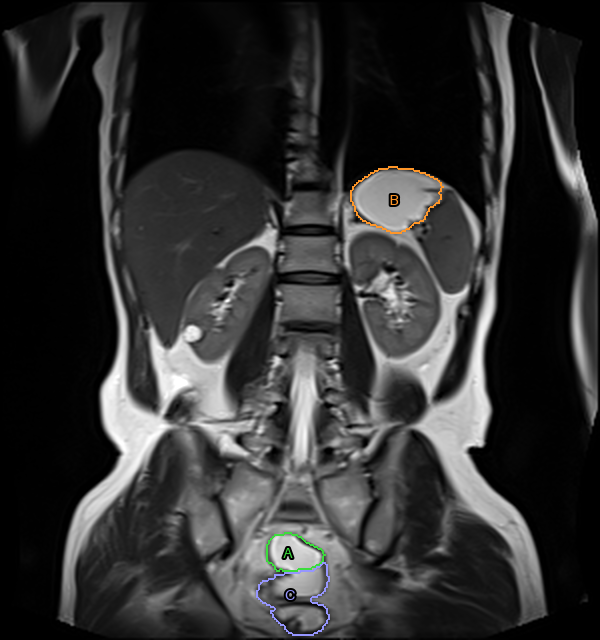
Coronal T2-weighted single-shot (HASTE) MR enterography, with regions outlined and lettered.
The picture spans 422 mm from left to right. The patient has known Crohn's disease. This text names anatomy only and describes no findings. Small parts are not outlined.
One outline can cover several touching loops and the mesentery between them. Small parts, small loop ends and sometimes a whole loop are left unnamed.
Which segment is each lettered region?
A: sigmoid colon
B: stomach
C: rectum